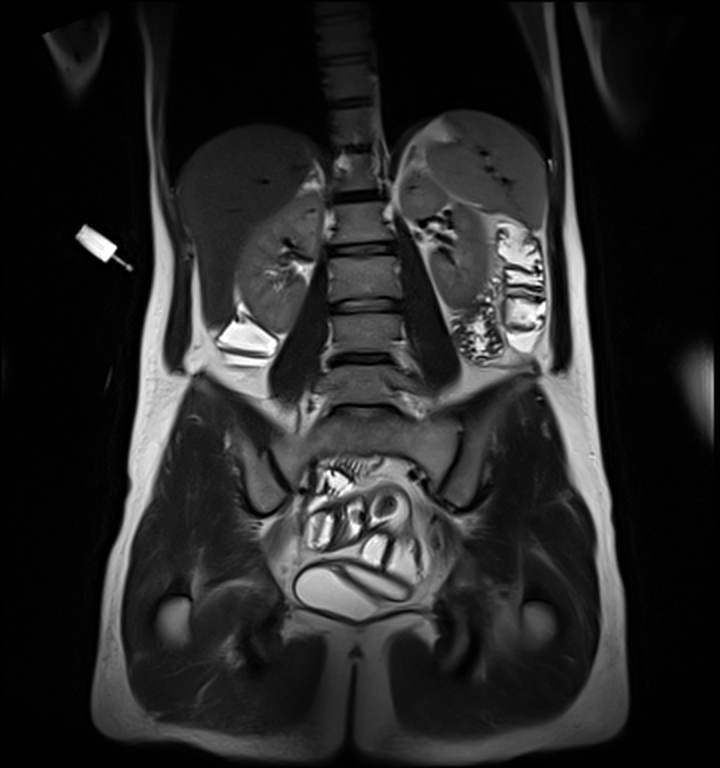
Bowel MRI (enterography), T2-weighted, coronal plane.
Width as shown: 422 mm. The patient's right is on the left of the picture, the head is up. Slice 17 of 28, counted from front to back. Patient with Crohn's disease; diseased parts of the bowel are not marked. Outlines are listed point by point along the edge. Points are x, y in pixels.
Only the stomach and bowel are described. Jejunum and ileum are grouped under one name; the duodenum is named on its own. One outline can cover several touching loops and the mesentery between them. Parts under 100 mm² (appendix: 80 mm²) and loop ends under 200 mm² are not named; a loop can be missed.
Seen on this image: the stomach on the patient's left, the small intestine on both sides of the midline, the ascending colon on the patient's right, the descending colon on the patient's left, the sigmoid colon on both sides of the midline and the rectum.
{"stomach": "outline (436, 116) (445, 116) (455, 128) (457, 139) (453, 143) (430, 145) (416, 139) (420, 128)", "small intestine": "outline (340, 456) (361, 460) (361, 473) (353, 489) (317, 511) (306, 511) (304, 502) (318, 485) (318, 468); outline (492, 274) (501, 278) (503, 286) (497, 304) (503, 353) (491, 365) (478, 367) (458, 353) (452, 341) (450, 322) (458, 310) (472, 305) (474, 296)", "ascending colon": "outline (240, 300) (247, 304) (258, 324) (279, 338) (275, 355) (263, 367) (232, 367) (214, 345) (214, 334) (230, 321)", "descending colon": "outline (502, 218) (521, 222) (541, 244) (547, 313) (543, 333) (529, 353) (512, 351) (504, 339) (500, 319) (504, 264) (494, 247) (494, 226)", "sigmoid colon": "outline (380, 484) (395, 484) (409, 492) (411, 537) (418, 542) (425, 540) (429, 564) (427, 575) (419, 583) (396, 581) (385, 571) (362, 563) (358, 552) (363, 537) (333, 551) (310, 551) (304, 543) (304, 524) (310, 512)", "rectum": "outline (338, 558) (359, 560) (396, 582) (407, 582) (413, 586) (413, 593) (407, 601) (378, 599) (377, 613) (361, 623) (304, 609) (292, 595) (296, 572) (312, 562)"}